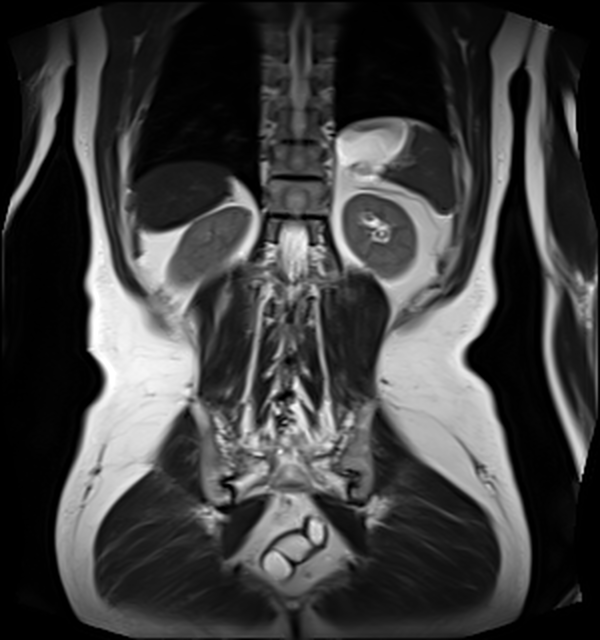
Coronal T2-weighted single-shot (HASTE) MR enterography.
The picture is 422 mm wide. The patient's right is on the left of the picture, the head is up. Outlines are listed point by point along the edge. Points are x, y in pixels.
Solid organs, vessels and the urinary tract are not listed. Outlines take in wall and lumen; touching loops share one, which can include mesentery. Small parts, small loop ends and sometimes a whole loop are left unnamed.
This slice shows the stomach on the left side, the sigmoid colon and the rectum.
Bowel segments:
- Stomach: outline (366, 118) (403, 118) (407, 122) (405, 147) (373, 179) (356, 177) (347, 167) (340, 165) (336, 157) (338, 134)
- Sigmoid colon: outline (308, 514) (317, 514) (329, 526) (329, 533) (323, 539) (314, 539) (302, 527) (302, 520)
- Rectum: outline (300, 526) (314, 540) (323, 540) (327, 536) (327, 545) (300, 563) (287, 581) (272, 581) (260, 567) (262, 552) (278, 534)